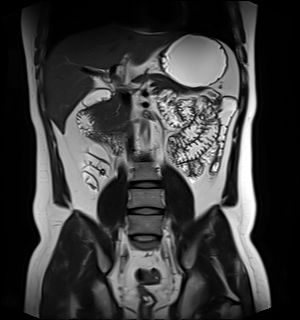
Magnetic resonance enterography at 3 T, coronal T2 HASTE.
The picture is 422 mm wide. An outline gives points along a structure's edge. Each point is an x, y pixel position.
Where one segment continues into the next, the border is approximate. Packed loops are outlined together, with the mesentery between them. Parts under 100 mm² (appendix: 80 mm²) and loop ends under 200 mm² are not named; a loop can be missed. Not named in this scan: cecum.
Seen on this image: the stomach on the left side, the duodenum, the small bowel on both sides, the ascending colon on the right side, the transverse colon on the left side, the descending colon on the left side, the sigmoid colon and the rectum.
Stomach: outline 187,33 201,34 211,37 218,41 226,52 227,67 224,74 217,81 205,87 188,87 182,85 171,79 161,69 159,62 160,53 174,40.
Duodenum, 2 separate parts: outline 101,87 110,89 113,92 113,96 107,101 92,105 89,110 94,118 96,127 100,131 116,133 122,136 124,149 119,156 114,156 112,154 111,148 106,142 94,142 82,134 76,124 76,113 85,107 82,104 83,97 89,91; outline 144,109 148,110 152,114 155,119 154,121 151,121 142,116 142,111.
The small bowel appears in 2 parts: outline 86,151 106,164 110,163 109,173 107,177 101,178 96,174 94,175 98,182 97,191 91,190 83,181 82,157; outline 162,89 171,89 183,98 200,95 206,98 217,109 215,114 218,123 218,131 215,138 217,149 213,159 204,166 202,173 194,182 189,181 186,175 173,163 167,151 169,136 177,133 180,129 170,126 158,110 157,97.
The ascending colon is seen at outline 92,144 100,144 105,149 111,158 109,163 104,162 86,150.
The transverse colon is seen at outline 202,88 213,88 221,94 220,106 218,108 216,108 206,97 200,94 200,90.
The descending colon lies at outline 224,95 230,95 236,98 237,109 231,118 227,129 220,167 214,176 210,177 209,167 218,149 216,138 219,131 219,123 216,114 218,109 221,106 221,98.
The sigmoid colon occupies outline 139,268 146,270 156,268 160,273 161,281 158,284 151,285 139,283 135,279 134,275 135,271.
The rectum lies at outline 140,284 143,285 142,286 151,293 156,299 156,303 151,309 150,315 146,319 143,318 138,311 138,306 140,302 140,293 138,291 138,286.